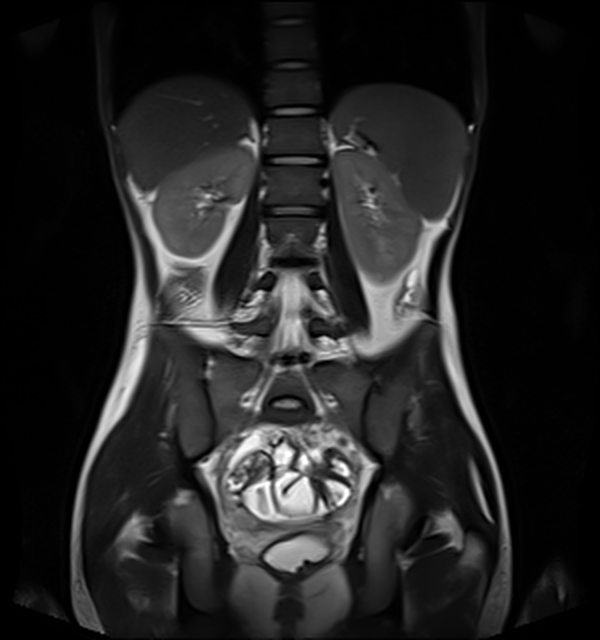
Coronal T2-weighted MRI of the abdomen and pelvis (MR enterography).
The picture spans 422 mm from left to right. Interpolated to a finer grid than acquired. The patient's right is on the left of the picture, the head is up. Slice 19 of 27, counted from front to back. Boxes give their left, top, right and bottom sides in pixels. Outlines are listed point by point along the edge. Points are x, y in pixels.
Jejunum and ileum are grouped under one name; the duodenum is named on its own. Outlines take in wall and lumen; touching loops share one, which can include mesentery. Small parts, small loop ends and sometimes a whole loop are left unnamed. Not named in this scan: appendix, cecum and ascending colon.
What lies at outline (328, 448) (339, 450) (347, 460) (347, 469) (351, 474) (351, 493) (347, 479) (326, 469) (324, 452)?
Sigmoid colon.
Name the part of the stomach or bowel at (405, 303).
Descending colon.
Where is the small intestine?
Box left=164, top=270, right=203, bottom=313; box left=224, top=430, right=349, bottom=523.
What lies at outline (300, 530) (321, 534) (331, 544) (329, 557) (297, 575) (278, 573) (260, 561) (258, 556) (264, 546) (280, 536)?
Rectum.
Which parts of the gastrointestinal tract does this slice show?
The slice passes through the small intestine on both sides of the midline, the descending colon to the left of the midline, the sigmoid colon to the left of the midline and the rectum.